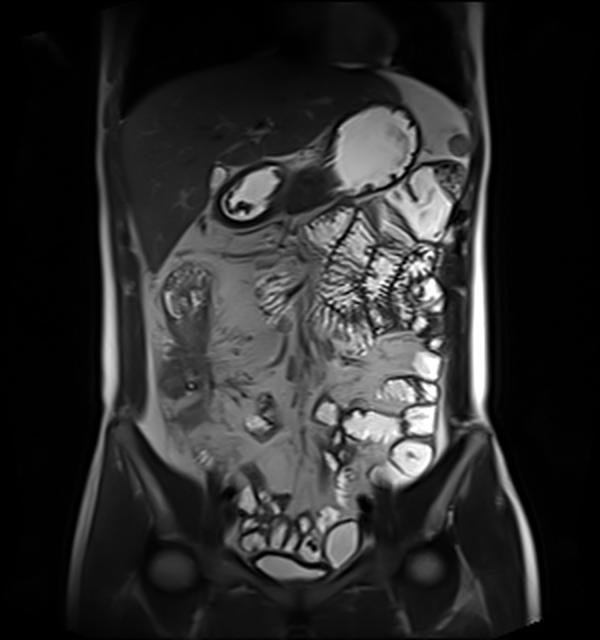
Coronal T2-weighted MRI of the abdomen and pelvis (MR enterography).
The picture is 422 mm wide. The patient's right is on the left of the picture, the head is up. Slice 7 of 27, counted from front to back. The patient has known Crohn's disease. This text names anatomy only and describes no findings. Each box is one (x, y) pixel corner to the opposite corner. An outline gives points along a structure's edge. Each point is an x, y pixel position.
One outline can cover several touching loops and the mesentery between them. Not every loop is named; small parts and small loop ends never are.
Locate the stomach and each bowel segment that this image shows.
Seen on this image: the stomach on both sides of the midline, the small intestine on both sides of the midline, the cecum to the right of the midline, the ascending colon to the right of the midline, the transverse colon to the left of the midline and the sigmoid colon to the left of the midline.
The stomach appears in 2 parts: box (214, 162) to (287, 227); box (322, 102) to (421, 197).
Small intestine, 4 separate parts: outline 200,354 209,360 209,369 215,376 213,399 205,402 205,421 196,425 195,429 186,429 182,427 178,414 180,410 197,406 202,399 202,390 192,381 194,366; outline 342,202 365,202 382,242 404,248 413,248 418,242 445,244 445,261 441,268 441,283 445,288 445,347 437,382 441,390 437,402 437,425 431,433 404,433 391,443 368,443 359,448 351,464 357,477 351,484 349,501 339,521 323,532 319,561 306,563 279,551 248,553 238,543 242,518 236,507 236,498 248,483 242,468 246,464 255,464 270,492 291,494 291,501 285,508 285,515 290,518 304,510 315,512 326,504 333,504 334,474 322,463 322,446 328,443 330,428 312,419 316,400 327,394 342,406 353,402 360,408 399,414 404,404 393,399 380,401 376,399 376,390 390,376 411,374 412,358 422,349 422,340 413,331 390,331 375,340 365,357 348,359 336,351 323,331 310,323 308,304 318,266 303,247 282,247 282,244 298,226; box (244, 392) to (279, 441); box (254, 272) to (293, 323).
Cecum: box (158, 350) to (197, 399).
Ascending colon: box (160, 262) to (211, 357).
Transverse colon: outline 432,160 455,160 465,168 461,195 455,202 443,239 437,243 418,241 413,247 382,241 366,202 405,180 418,164.
The sigmoid colon appears in 2 parts: box (322, 518) to (363, 569); box (366, 432) to (435, 487).